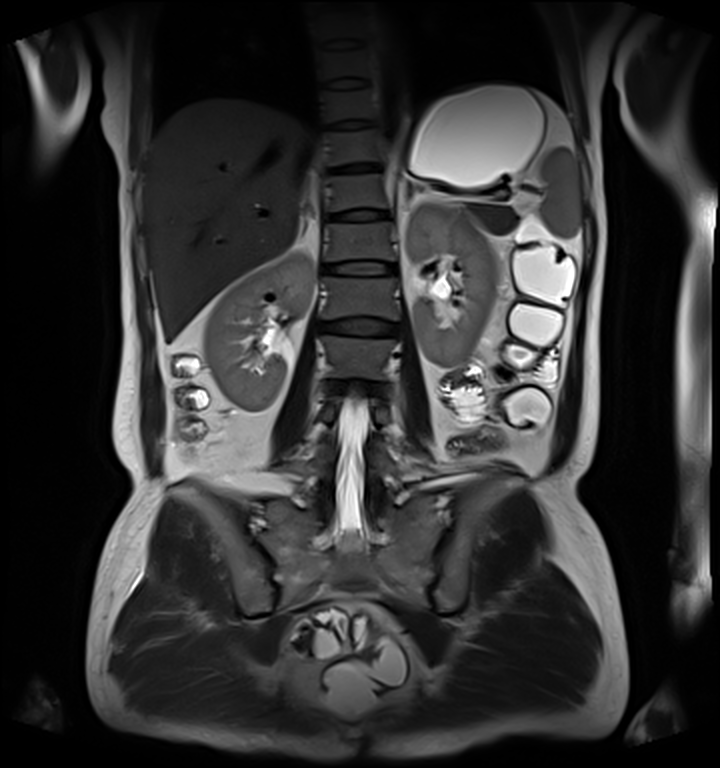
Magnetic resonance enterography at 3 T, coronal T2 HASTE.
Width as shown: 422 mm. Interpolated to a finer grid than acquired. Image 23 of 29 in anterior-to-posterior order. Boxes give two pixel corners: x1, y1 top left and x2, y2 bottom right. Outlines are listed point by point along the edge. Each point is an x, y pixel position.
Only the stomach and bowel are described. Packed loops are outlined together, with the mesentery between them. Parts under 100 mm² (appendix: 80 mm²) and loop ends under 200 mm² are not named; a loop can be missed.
The stomach lies at box x1=404 y1=80 x2=547 y2=191.
Small intestine, 3 separate parts: box x1=290 y1=606 x2=359 y2=661; box x1=438 y1=358 x2=507 y2=457; outline 550,352 559,352 561,363 557,383 546,387 532,374.
Ascending colon, 2 separate parts: box x1=168 y1=352 x2=201 y2=379; box x1=170 y1=382 x2=211 y2=445.
The descending colon appears in 2 parts: outline 526,214 535,214 575,258 577,281 557,345 546,351 533,369 502,381 492,368 498,363 498,344 506,337 506,312 516,295 508,256 512,236; box x1=494 y1=384 x2=553 y2=435.
The sigmoid colon lies at box x1=352 y1=614 x2=393 y2=651.
Rectum: box x1=318 y1=638 x2=409 y2=723.